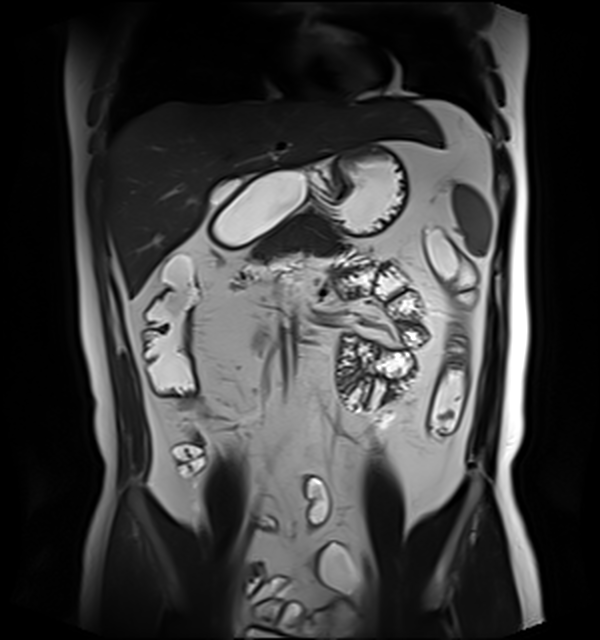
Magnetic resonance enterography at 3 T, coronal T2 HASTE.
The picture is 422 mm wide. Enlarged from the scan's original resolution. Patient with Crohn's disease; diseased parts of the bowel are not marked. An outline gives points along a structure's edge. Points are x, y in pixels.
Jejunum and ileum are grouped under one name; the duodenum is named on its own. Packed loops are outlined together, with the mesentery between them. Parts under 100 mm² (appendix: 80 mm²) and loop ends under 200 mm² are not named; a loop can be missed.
The slice passes through the stomach on both sides of the midline, the small bowel on both sides of the midline, the appendix on the patient's right, the cecum on the patient's right, the ascending colon on the patient's right, the descending colon on the patient's left and the sigmoid colon.
Stomach: outline 370,144 381,144 393,150 401,158 409,180 409,197 403,213 381,233 371,237 348,235 313,201 308,201 275,229 243,249 222,249 208,237 206,228 216,208 242,182 272,168 329,162 342,152 359,150.
The small bowel appears in 7 parts: outline 174,440 191,440 196,446 209,448 209,465 191,481 182,481 174,471 168,449 168,444; outline 248,262 253,262 259,266 261,277 257,281 252,281 245,289 230,291 228,287 230,278 235,276 238,270; outline 252,562 263,562 270,576 289,576 291,587 285,599 299,600 310,612 340,598 347,598 349,609 344,609 321,635 284,631 260,621 252,615 250,602 242,591; outline 262,514 269,514 277,520 275,531 266,531 258,527 258,516; outline 278,260 301,262 291,285 282,285 274,279 270,264; outline 306,474 317,474 323,478 333,502 329,519 311,533 306,523 308,502 302,493 302,478; outline 350,246 378,262 397,262 423,298 423,323 431,332 429,341 415,352 419,364 415,379 401,397 387,406 395,412 395,419 387,429 378,429 371,415 358,415 344,409 334,385 340,334 357,332 377,340 386,348 402,347 394,322 375,297 368,295 344,301 334,291 330,273 332,260.
Appendix: outline 194,430 199,430 201,432 201,437 205,440 203,445 196,445 192,441 190,434.
The cecum occupies outline 188,396 199,396 201,403 189,416 195,420 191,433 184,435 178,427 176,404 180,398.
Ascending colon: outline 176,252 187,252 193,258 201,292 201,299 193,310 191,344 201,393 197,397 164,399 156,395 146,381 140,332 146,327 142,317 144,308 164,287 158,281 158,272.
The descending colon lies at outline 424,226 441,226 479,270 479,305 471,320 471,385 465,415 461,425 439,441 434,441 426,431 426,410 442,363 450,298 422,255 420,230.
The sigmoid colon occupies outline 330,540 343,542 351,550 359,568 361,583 349,593 336,593 324,587 314,575 314,554.